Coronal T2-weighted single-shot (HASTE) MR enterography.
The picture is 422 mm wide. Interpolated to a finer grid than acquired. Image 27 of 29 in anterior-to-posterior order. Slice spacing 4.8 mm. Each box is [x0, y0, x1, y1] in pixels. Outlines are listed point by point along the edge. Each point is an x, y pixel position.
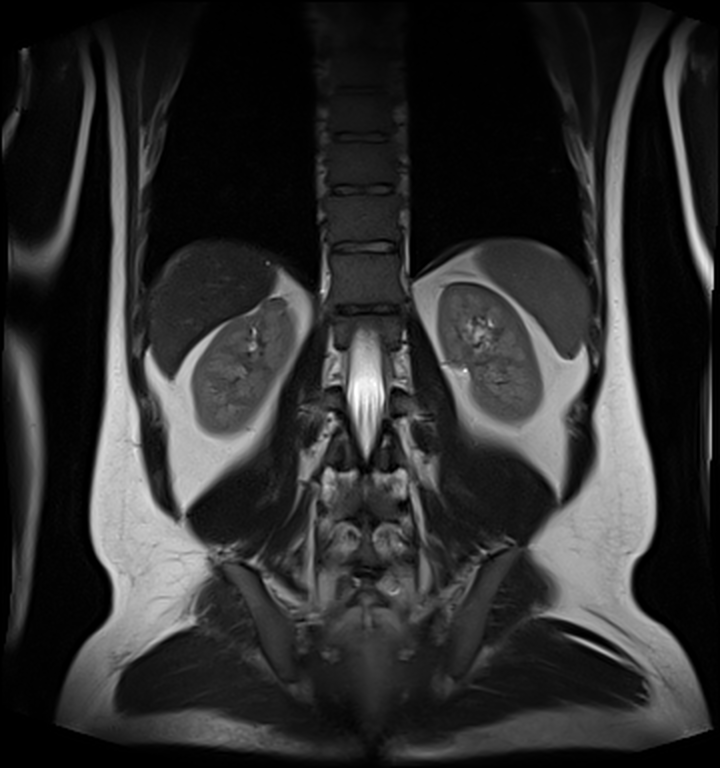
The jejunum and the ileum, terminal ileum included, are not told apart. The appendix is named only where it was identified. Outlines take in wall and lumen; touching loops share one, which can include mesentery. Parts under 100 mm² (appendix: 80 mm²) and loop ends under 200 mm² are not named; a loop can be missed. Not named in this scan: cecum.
This image shows no part of the stomach, small intestine, colon or rectum.